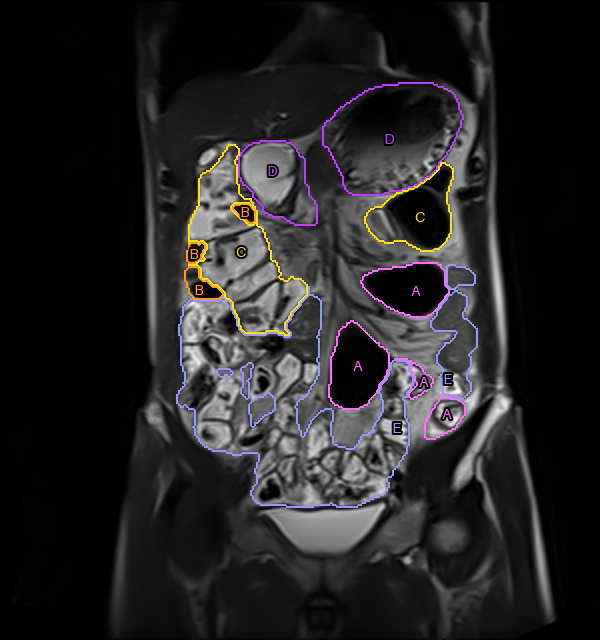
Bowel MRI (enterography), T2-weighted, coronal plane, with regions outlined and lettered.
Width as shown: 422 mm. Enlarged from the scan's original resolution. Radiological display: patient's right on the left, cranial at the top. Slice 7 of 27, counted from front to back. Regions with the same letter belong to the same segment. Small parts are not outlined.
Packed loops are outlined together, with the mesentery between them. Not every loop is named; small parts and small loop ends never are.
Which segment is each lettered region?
A: sigmoid colon
B: ascending colon
C: transverse colon
D: stomach
E: small intestine